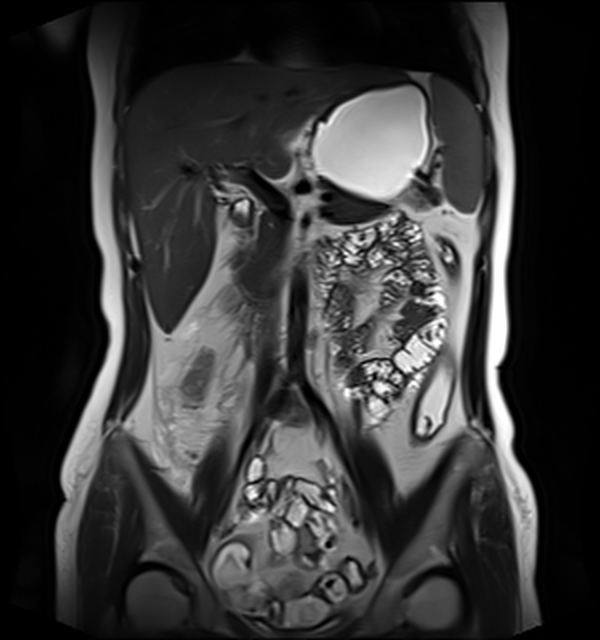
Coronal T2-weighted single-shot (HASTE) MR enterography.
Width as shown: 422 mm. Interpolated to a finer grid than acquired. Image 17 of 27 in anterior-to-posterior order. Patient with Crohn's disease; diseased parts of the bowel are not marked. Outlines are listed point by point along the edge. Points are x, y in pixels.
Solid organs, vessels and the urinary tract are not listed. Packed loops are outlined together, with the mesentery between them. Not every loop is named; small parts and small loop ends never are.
Stomach: outline (402, 82) (417, 82) (429, 98) (431, 149) (409, 187) (395, 199) (378, 203) (350, 195) (318, 177) (308, 155) (314, 120) (332, 104) (348, 96) (368, 88).
The duodenum appears in 3 parts: outline (230, 286) (243, 288) (247, 297) (255, 300) (263, 310) (263, 319) (255, 335) (240, 335) (236, 326) (220, 311) (222, 292); outline (242, 194) (249, 196) (255, 204) (251, 235) (243, 237) (244, 230) (234, 225) (228, 215) (230, 204); outline (324, 236) (333, 242) (337, 263) (331, 268) (333, 285) (327, 301) (322, 303) (314, 293) (310, 248) (314, 240).
Small intestine, 2 separate parts: outline (256, 454) (265, 460) (266, 478) (279, 480) (284, 476) (301, 476) (323, 484) (324, 474) (316, 465) (320, 458) (329, 464) (337, 478) (337, 549) (329, 554) (327, 569) (337, 570) (339, 566) (351, 593) (319, 627) (262, 629) (244, 617) (234, 605) (248, 593) (247, 587) (218, 589) (204, 579) (204, 564) (212, 554) (232, 536) (248, 534) (255, 538) (257, 565) (253, 575) (265, 580) (270, 590) (278, 587) (286, 572) (297, 570) (301, 578) (299, 593) (303, 594) (324, 573) (321, 567) (302, 569) (291, 557) (281, 565) (272, 565) (272, 550) (268, 543) (271, 515) (264, 515) (255, 523) (238, 519) (242, 488) (246, 483) (244, 470); outline (392, 210) (401, 210) (423, 228) (427, 253) (447, 296) (447, 335) (435, 352) (423, 383) (415, 391) (406, 389) (393, 402) (387, 419) (370, 427) (364, 423) (362, 408) (342, 395) (340, 376) (334, 373) (330, 363) (328, 342) (332, 339) (332, 332) (326, 323) (324, 310) (334, 285) (332, 268) (338, 263) (334, 242) (344, 232) (369, 226), excluding the area inside outline (340, 268) (347, 268) (349, 270) (347, 272) (347, 283) (338, 277) (338, 270), outline (376, 270) (383, 270) (377, 280) (381, 284) (379, 307) (363, 323) (354, 325) (356, 294) (368, 287) (368, 274) and outline (398, 304) (401, 304) (399, 319) (392, 321) (387, 330) (387, 339) (395, 346) (391, 355) (389, 357) (370, 357) (356, 363) (356, 358) (360, 354) (369, 354) (376, 347) (376, 326) (381, 324) (390, 315) (390, 310) (393, 310).
The ascending colon is seen at outline (208, 346) (213, 350) (213, 375) (209, 389) (201, 401) (190, 403) (182, 395) (182, 380) (192, 369) (200, 350).
The descending colon appears in 2 parts: outline (444, 342) (449, 344) (455, 358) (453, 397) (441, 427) (429, 443) (425, 447) (419, 443) (410, 447) (406, 443) (406, 418) (412, 413) (414, 400); outline (452, 246) (459, 256) (459, 267) (461, 268) (457, 287) (450, 285) (446, 275) (448, 270) (442, 261).
The sigmoid colon lies at outline (348, 556) (361, 564) (361, 575) (367, 582) (357, 593) (350, 591) (348, 580) (340, 571) (340, 564).